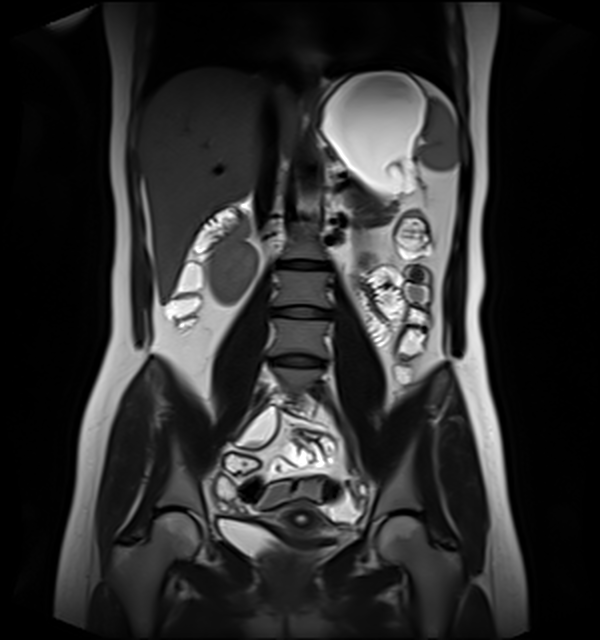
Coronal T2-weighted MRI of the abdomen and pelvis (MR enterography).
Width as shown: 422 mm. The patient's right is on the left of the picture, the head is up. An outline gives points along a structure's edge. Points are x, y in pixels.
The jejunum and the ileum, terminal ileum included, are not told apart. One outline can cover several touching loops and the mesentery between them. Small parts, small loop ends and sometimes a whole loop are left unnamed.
The slice passes through the stomach on the left side, the duodenum on the right side, the small intestine (jejunum and ileum) on both sides, the ascending colon on the right side, the transverse colon on the left side, the descending colon on the left side and the sigmoid colon on both sides.
Bowel segments:
- Stomach: outline 374,68 397,68 409,72 423,86 429,98 425,129 415,144 419,185 393,207 382,205 348,173 316,129 318,110 334,86 358,70
- Duodenum: outline 246,198 251,200 249,215 234,225 207,253 196,257 190,251 190,246 204,222 216,210
- Small intestine (jejunum and ileum): outline 220,472 227,474 239,488 239,499 229,509 220,507 212,491 214,478; outline 274,392 289,396 292,402 302,408 313,406 311,421 321,426 324,432 331,434 337,444 335,461 331,465 308,465 294,469 283,477 268,475 268,464 280,453 282,446 290,440 300,439 294,426 280,415 278,406 270,401; outline 364,256 369,256 374,264 391,264 403,272 403,321 385,347 376,347 370,339 364,327 364,312 354,293 352,276
- Ascending colon: outline 190,258 203,264 203,305 197,314 195,325 187,333 182,333 166,319 162,304 172,295 178,274
- Transverse colon: outline 412,264 421,264 422,266 425,266 427,268 425,277 422,277 421,279 410,277 408,268
- Descending colon: outline 414,208 425,216 429,224 433,251 429,257 406,261 396,251 392,230 396,222; outline 408,266 407,273 414,280 425,278 428,268 433,274 433,325 423,353 409,363 398,361 392,351 396,336 404,325 406,302 402,295 402,284 404,270
- Sigmoid colon: outline 266,406 277,408 279,431 267,447 259,451 243,452 261,460 261,467 251,473 259,474 266,482 314,474 335,478 358,498 365,496 369,500 365,515 357,523 332,525 330,508 327,505 320,507 305,497 290,497 271,511 260,511 240,499 240,488 228,475 230,472 222,465 222,460 230,452 242,451 234,445 236,438 242,428